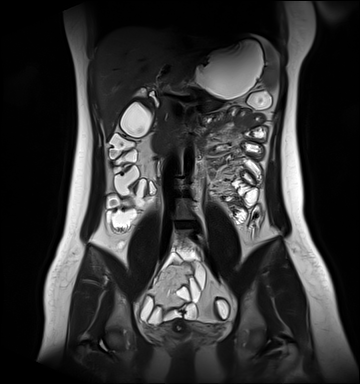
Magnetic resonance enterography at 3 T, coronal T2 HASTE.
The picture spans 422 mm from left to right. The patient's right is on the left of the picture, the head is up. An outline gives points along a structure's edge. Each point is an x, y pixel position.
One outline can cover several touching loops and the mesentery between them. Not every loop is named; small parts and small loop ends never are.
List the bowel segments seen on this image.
Seen on this image: the stomach on both sides of the midline, the duodenum, the small intestine on both sides of the midline, the ascending colon to the right of the midline, the transverse colon to the right of the midline, the descending colon to the left of the midline and the sigmoid colon to the left of the midline.
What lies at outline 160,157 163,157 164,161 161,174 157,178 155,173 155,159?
Duodenum.
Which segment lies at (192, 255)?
Small intestine.
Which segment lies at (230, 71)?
Stomach.
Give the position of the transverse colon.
Outline 115,132 135,141 135,147 138,152 135,163 139,169 140,176 153,181 156,186 156,193 153,198 147,199 139,208 135,208 129,197 120,195 113,187 113,169 115,164 108,157 108,141.